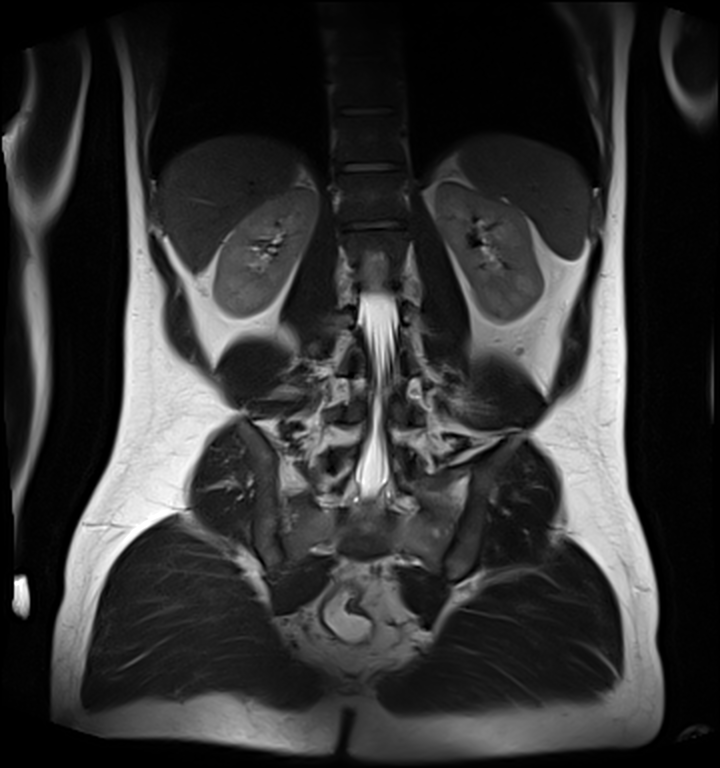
Bowel MRI (enterography), T2-weighted, coronal plane.
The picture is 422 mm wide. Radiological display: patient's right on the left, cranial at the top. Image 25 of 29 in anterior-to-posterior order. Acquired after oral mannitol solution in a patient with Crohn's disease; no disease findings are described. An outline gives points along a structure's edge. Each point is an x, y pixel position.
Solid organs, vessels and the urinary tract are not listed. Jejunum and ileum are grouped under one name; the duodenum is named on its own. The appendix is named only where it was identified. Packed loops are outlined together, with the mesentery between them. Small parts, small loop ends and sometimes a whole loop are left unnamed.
The slice passes through the rectum.
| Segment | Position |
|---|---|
| rectum | outline (344, 580) (355, 580) (363, 588) (361, 607) (375, 622) (373, 637) (363, 645) (346, 645) (334, 639) (318, 621) (322, 598) |